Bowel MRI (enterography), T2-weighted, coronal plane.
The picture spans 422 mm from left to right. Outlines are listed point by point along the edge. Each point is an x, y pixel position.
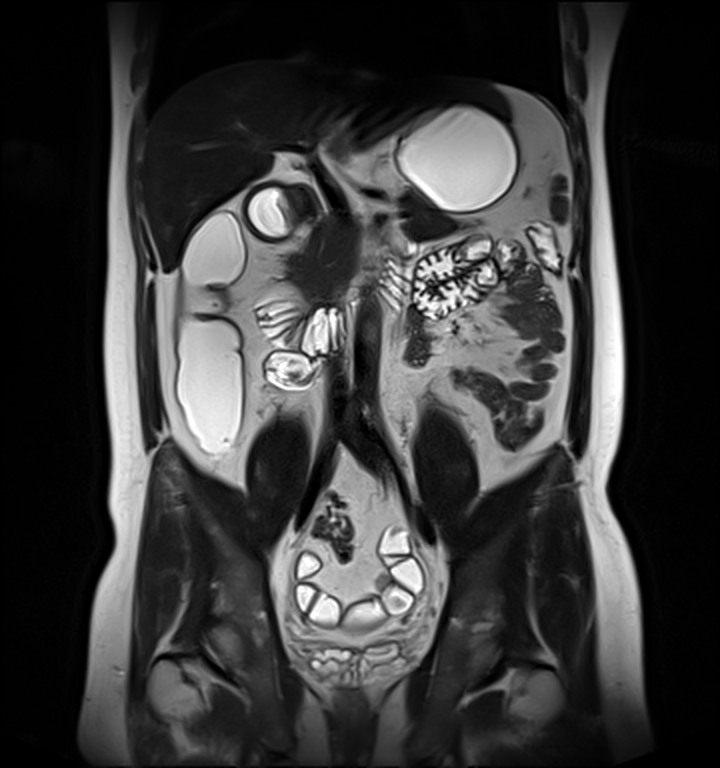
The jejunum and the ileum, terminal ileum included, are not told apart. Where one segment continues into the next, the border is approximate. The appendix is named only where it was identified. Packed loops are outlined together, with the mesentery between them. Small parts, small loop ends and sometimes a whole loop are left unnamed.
This slice shows the stomach on both sides, the duodenum on both sides, the jejunum/ileum on both sides, the ascending colon on the right side, the descending colon on the left side, the sigmoid colon and the rectum.
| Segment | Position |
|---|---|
| stomach | outline 262,182 295,184 293,195 303,210 303,219 279,243 258,239 244,221 244,196; outline 454,102 479,104 505,118 517,136 521,152 513,187 499,201 475,213 438,209 406,181 394,163 398,140 422,116 |
| duodenum | outline 354,298 359,298 359,309 353,312 351,341 343,353 320,357 308,355 294,345 292,316 296,304 335,304; outline 298,180 313,186 323,204 323,213 309,225 300,223 304,219 304,210 294,195; outline 398,238 417,246 419,253 409,266 411,289 407,303 397,319 389,327 384,327 384,308 372,293 372,282 382,258 396,253 |
| jejunum/ileum | outline 270,296 293,304 293,345 308,356 323,358 321,371 307,389 264,389 262,360 270,351 270,344 256,325 254,304; outline 390,526 409,532 411,557 419,562 427,576 427,589 417,596 415,605 407,613 388,619 383,627 374,627 357,635 350,635 345,629 326,629 306,621 294,599 298,582 292,566 296,554 306,550 319,554 321,571 311,581 326,596 335,598 347,608 362,598 377,594 378,578 385,576 394,583 392,572 384,567 376,553 380,534; outline 472,234 519,242 543,272 561,312 565,347 551,358 557,375 547,384 539,409 521,427 504,425 500,412 510,397 508,386 512,382 534,381 520,367 522,350 530,342 500,317 500,306 508,301 501,285 483,301 458,307 443,319 423,324 431,342 423,365 414,367 404,357 408,347 406,314 416,256 422,250 441,248; outline 450,370 461,370 463,372 463,375 467,378 467,389 465,391 456,391 454,389 454,384 448,375 |
| ascending colon | outline 214,210 235,212 247,234 247,263 241,277 229,288 231,307 227,312 243,336 245,411 237,445 225,459 208,457 196,447 174,397 172,318 178,264 190,232 |
| descending colon | outline 540,408 543,410 543,425 533,439 524,441 522,426; outline 530,220 545,222 555,230 563,258 559,279 540,263 526,237 526,224 |
| sigmoid colon | outline 328,492 335,492 345,502 343,513 353,526 353,559 345,565 338,563 329,541 312,535 316,518 326,513 326,506 330,503; outline 470,370 479,372 480,374 491,374 492,376 495,376 507,390 507,397 499,404 499,413 497,415 499,416 499,421 503,424 503,427 506,430 508,428 521,428 521,439 525,443 520,445 515,451 508,451 505,447 500,445 500,442 496,437 496,432 494,431 494,422 498,416 492,413 490,404 482,403 481,401 476,401 474,399 474,392 470,389 470,378 468,377 468,372 |
| rectum | outline 338,688 361,690 363,699 367,702 367,709 359,713 338,711 336,709 336,690 |